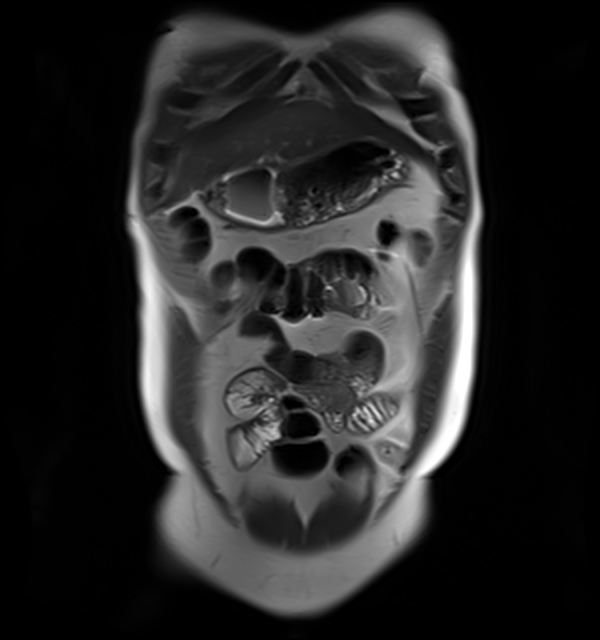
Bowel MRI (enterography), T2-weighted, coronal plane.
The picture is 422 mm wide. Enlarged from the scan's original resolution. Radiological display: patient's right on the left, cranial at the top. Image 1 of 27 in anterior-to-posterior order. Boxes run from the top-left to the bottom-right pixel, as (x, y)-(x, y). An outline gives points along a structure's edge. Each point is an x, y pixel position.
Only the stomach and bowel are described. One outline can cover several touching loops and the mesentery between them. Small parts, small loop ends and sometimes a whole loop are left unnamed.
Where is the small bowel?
Outline (302, 270) (315, 272) (326, 280) (363, 282) (377, 276) (375, 287) (385, 294) (387, 303) (376, 307) (369, 319) (356, 319) (335, 309) (326, 311) (321, 317) (304, 317) (297, 323) (290, 323) (275, 313) (269, 317) (273, 318) (292, 350) (303, 350) (314, 356) (341, 352) (348, 334) (356, 330) (375, 334) (383, 344) (383, 373) (371, 389) (395, 396) (399, 411) (377, 431) (369, 435) (354, 435) (349, 431) (334, 433) (311, 409) (292, 409) (283, 420) (283, 439) (251, 467) (236, 469) (228, 453) (226, 434) (240, 420) (224, 407) (224, 390) (242, 370) (267, 366) (264, 356) (276, 345) (271, 335) (242, 337) (242, 322) (248, 314) (260, 309) (260, 300) (268, 288) (281, 286) (294, 272).
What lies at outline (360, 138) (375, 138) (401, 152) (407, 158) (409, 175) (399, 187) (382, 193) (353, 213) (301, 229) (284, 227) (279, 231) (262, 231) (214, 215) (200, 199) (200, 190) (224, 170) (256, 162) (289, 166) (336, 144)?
Stomach.
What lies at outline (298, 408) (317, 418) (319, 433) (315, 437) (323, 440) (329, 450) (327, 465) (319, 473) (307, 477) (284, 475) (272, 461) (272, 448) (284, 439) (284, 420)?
Sigmoid colon.
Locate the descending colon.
Box (376, 440)-(403, 465).
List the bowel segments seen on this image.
The slice passes through the stomach on both sides of the midline, the small bowel on both sides of the midline, the transverse colon on both sides of the midline, the descending colon on the patient's left and the sigmoid colon.